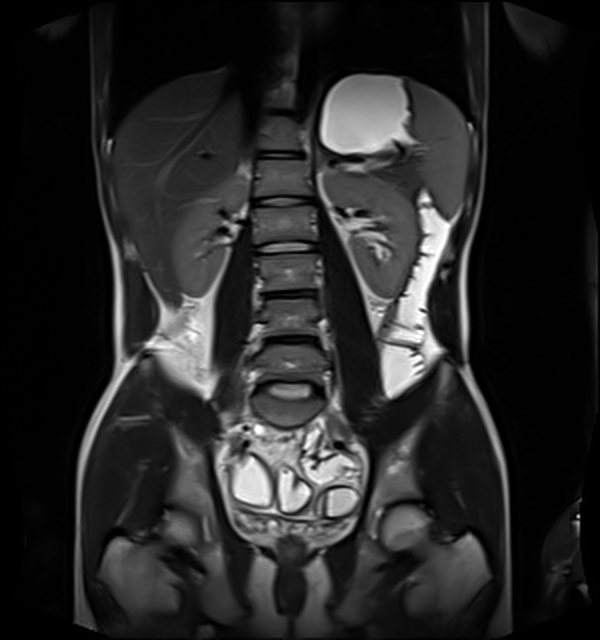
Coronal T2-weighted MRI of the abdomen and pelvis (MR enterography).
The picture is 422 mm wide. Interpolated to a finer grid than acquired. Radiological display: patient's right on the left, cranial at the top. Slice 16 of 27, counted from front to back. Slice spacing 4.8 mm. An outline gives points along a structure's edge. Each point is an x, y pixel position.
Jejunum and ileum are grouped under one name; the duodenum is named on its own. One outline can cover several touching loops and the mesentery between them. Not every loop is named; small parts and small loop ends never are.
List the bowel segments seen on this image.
The slice passes through the stomach on the left side, the jejunum/ileum, the descending colon on the left side, the sigmoid colon on both sides and the rectum.
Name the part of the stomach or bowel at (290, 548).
Rectum.
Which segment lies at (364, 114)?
Stomach.
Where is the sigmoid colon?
Outline (242, 452) (255, 452) (272, 470) (282, 464) (291, 466) (298, 476) (307, 480) (313, 486) (313, 497) (307, 509) (299, 515) (284, 515) (275, 503) (263, 509) (238, 503) (228, 491) (226, 466) (232, 456); outline (338, 484) (355, 488) (359, 492) (359, 505) (351, 515) (337, 521) (318, 517) (314, 513) (318, 494) (324, 488).
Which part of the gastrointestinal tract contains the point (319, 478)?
Jejunum/ileum.